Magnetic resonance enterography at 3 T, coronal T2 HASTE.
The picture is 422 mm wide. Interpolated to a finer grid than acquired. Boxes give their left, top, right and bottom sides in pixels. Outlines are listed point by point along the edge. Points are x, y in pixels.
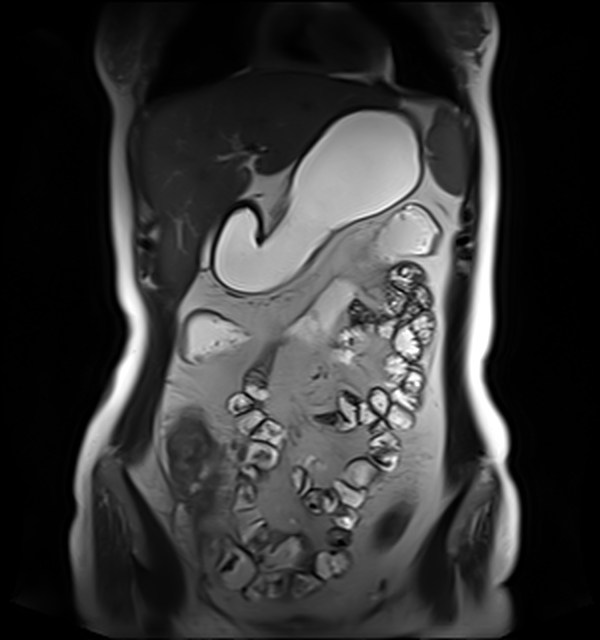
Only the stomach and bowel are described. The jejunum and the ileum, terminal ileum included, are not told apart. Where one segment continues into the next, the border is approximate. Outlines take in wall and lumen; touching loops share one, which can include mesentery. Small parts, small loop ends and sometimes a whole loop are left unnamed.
{"stomach": "outline (358, 108) (405, 110) (417, 120) (423, 148) (423, 179) (419, 187) (387, 211) (334, 233) (309, 265) (285, 285) (261, 295) (236, 295) (228, 291) (208, 269) (210, 246) (222, 218) (236, 204) (253, 202) (259, 208) (263, 227) (267, 230) (282, 209) (288, 178) (298, 158) (330, 120)", "small intestine (jejunum and ileum)": "outline (208, 474) (219, 474) (225, 479) (213, 492) (213, 513) (209, 517) (198, 519) (192, 508) (186, 505) (186, 494) (190, 488) (191, 493) (195, 494); outline (406, 260) (419, 264) (427, 274) (427, 287) (433, 294) (435, 331) (417, 362) (425, 374) (425, 385) (421, 405) (415, 412) (415, 423) (409, 429) (395, 432) (401, 440) (401, 461) (391, 473) (382, 475) (369, 486) (367, 497) (357, 510) (359, 521) (353, 528) (353, 541) (349, 546) (351, 565) (341, 577) (328, 579) (319, 589) (301, 597) (250, 603) (239, 591) (228, 591) (216, 581) (208, 569) (204, 545) (210, 538) (233, 536) (238, 539) (232, 504) (238, 470) (242, 465) (240, 454) (248, 443) (248, 436) (238, 431) (234, 416) (226, 409) (226, 400) (242, 387) (244, 372) (256, 361) (266, 344) (279, 342) (285, 336) (287, 343) (275, 350) (269, 374) (269, 397) (261, 407) (287, 430) (287, 439) (279, 463) (255, 482) (255, 509) (265, 518) (270, 530) (278, 534) (303, 534) (306, 554) (327, 548) (326, 534) (334, 525) (332, 518) (327, 513) (314, 515) (302, 505) (290, 481) (290, 472) (294, 466) (305, 466) (316, 488) (329, 488) (352, 458) (368, 455) (370, 432) (365, 425) (358, 425) (351, 431) (338, 431) (331, 425) (318, 423) (316, 416) (333, 412) (342, 390) (365, 400) (370, 388) (386, 387) (388, 378) (384, 358) (392, 351) (390, 342) (375, 331) (368, 331) (361, 341) (353, 344) (353, 361) (342, 363) (338, 359) (338, 334) (348, 325) (346, 312) (356, 298) (374, 312) (384, 307) (386, 272)", "cecum": "box left=166, top=442, right=207, bottom=489", "ascending colon": "outline (188, 406) (201, 410) (203, 423) (215, 442) (209, 453) (189, 445) (178, 445) (166, 435) (166, 428) (175, 424) (180, 419) (182, 410)", "transverse colon": "box left=178, top=308, right=251, bottom=363; outline (338, 274) (351, 276) (359, 284) (359, 293) (347, 306) (345, 325) (339, 333) (329, 343) (321, 345) (308, 345) (282, 335) (280, 330) (284, 324) (297, 316); box left=366, top=202, right=441, bottom=267", "sigmoid colon": "box left=370, top=496, right=415, bottom=551"}